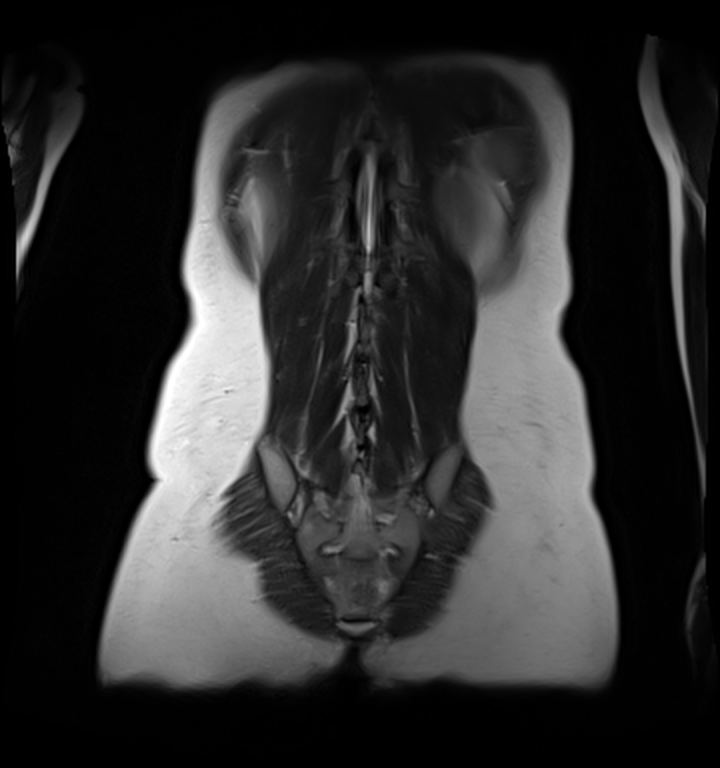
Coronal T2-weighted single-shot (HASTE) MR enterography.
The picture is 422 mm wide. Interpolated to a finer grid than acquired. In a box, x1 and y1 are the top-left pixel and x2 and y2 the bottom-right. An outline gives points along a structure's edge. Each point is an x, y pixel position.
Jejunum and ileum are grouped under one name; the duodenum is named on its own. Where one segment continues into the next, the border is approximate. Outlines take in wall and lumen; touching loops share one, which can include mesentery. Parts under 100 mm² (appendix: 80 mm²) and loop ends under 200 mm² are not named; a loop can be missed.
This image shows no part of the stomach, small intestine, colon or rectum.